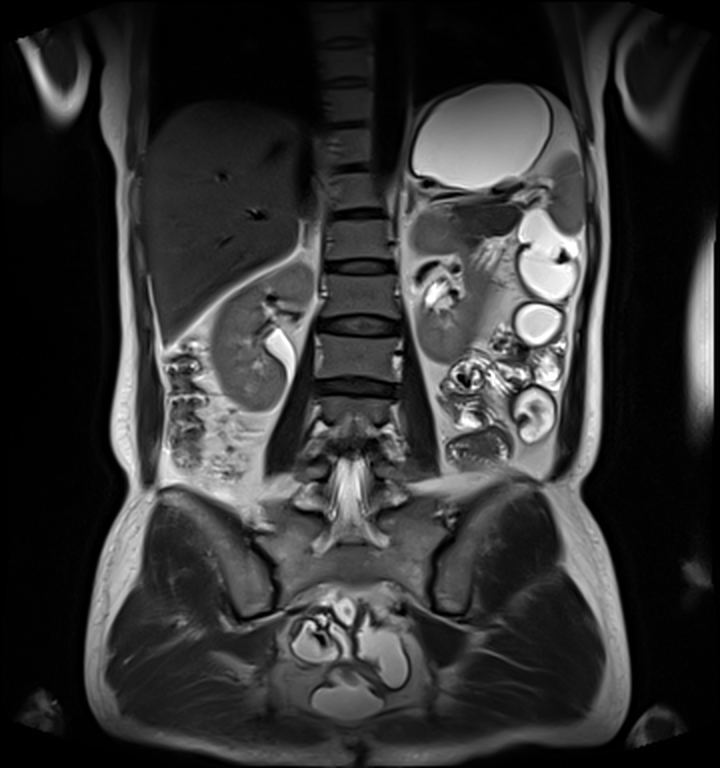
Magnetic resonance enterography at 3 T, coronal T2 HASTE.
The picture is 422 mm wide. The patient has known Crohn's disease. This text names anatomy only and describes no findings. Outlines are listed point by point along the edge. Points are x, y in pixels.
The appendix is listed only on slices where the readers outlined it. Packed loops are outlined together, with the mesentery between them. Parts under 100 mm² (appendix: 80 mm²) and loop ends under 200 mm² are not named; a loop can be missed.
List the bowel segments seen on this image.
The slice passes through the stomach on the patient's left, the small bowel on both sides of the midline, the ascending colon on the patient's right, the descending colon on the patient's left, the sigmoid colon and the rectum.
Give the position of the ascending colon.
Outline 186,334 193,334 199,340 199,347 193,355 199,358 201,371 192,375 191,381 203,388 209,398 207,405 197,410 197,415 205,422 205,435 201,440 203,463 195,471 184,471 172,465 172,434 168,433 170,382 164,371 164,358 188,353 180,345 180,338.
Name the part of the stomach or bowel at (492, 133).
Stomach.
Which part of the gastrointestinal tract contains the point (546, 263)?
Descending colon.
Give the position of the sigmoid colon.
Outline 366,608 371,608 380,620 397,628 401,639 382,647 373,659 358,659 354,657 352,632.
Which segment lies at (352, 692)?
Rectum.
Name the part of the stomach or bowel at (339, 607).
Small bowel.